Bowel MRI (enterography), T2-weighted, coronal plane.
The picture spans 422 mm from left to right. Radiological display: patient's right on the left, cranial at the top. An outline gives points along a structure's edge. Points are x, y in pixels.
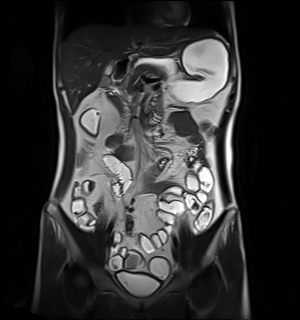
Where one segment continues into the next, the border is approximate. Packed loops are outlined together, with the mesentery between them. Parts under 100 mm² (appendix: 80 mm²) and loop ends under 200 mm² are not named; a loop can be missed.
The stomach lies at outline 205,37 219,38 226,45 230,59 230,73 225,87 213,97 203,102 182,103 177,101 167,91 165,74 158,67 148,65 133,67 133,61 139,55 172,57 178,63 179,55 187,44.
Duodenum, 2 separate parts: outline 131,52 137,52 137,57 128,64 128,68 126,70 126,74 123,81 119,85 113,85 109,77 110,74 117,62 123,60; outline 156,96 161,97 162,108 164,113 161,121 158,124 151,125 149,124 148,121 150,117 154,115 154,113 147,111 147,104 151,98.
Small bowel, 8 separate parts: outline 85,180 93,181 95,183 94,188 88,195 83,194 80,191 80,189 78,188 75,194 77,196 81,196 85,199 87,210 96,218 96,223 93,230 85,230 80,228 75,222 75,216 70,210 71,195 73,190 72,185 76,181 81,184; outline 100,199 102,200 102,208 100,211 100,214 97,216 93,209 93,205; outline 117,133 123,135 124,140 122,144 124,146 132,147 130,151 132,158 124,162 132,172 132,183 120,198 116,197 111,189 110,181 113,174 105,166 102,160 102,157 106,152 106,138; outline 115,89 118,90 119,98 122,103 128,106 129,108 129,113 124,116 121,115 118,108 108,99 106,95 107,91; outline 115,230 118,231 120,235 122,236 122,239 119,244 126,247 127,251 122,260 122,268 113,271 108,267 107,261 109,255 109,248 112,244 112,234; outline 132,199 134,200 132,203 132,206 134,209 132,212 131,212 129,214 129,215 128,215 126,217 125,208 131,203 131,200; outline 182,110 189,111 191,117 197,124 207,120 215,127 215,131 211,136 207,136 204,132 201,133 205,141 205,156 214,179 214,184 207,195 207,201 200,208 197,214 194,215 187,210 183,214 178,216 166,242 153,252 147,253 139,244 138,234 141,232 149,236 164,226 163,222 156,215 156,210 158,208 156,202 157,196 154,193 145,193 146,182 152,176 151,168 161,158 172,156 172,162 167,164 160,173 154,178 154,180 156,182 165,180 170,181 186,188 184,177 189,169 182,158 182,154 193,145 187,141 185,137 176,134 174,127 166,122 171,112; outline 145,124 148,124 151,126 156,126 159,124 162,129 161,133 159,135 152,134 149,130 147,130.
Ascending colon: outline 89,108 94,108 100,113 99,129 94,141 95,146 92,158 86,164 78,166 76,157 79,152 82,139 79,131 79,116.
The transverse colon lies at outline 169,104 174,104 178,106 185,106 187,108 187,109 176,108 175,107 172,107 171,106 168,106.
The descending colon occupies outline 209,200 213,200 214,202 214,211 212,219 205,228 200,231 194,232 193,221.
The sigmoid colon appears in 3 parts: outline 130,249 138,251 145,259 145,264 142,268 131,270 123,267 123,260 126,256 128,250; outline 128,216 130,216 133,221 131,235 128,235 126,233 125,228; outline 154,256 165,257 171,265 171,271 169,276 163,280 153,275 147,268 147,263 149,259.